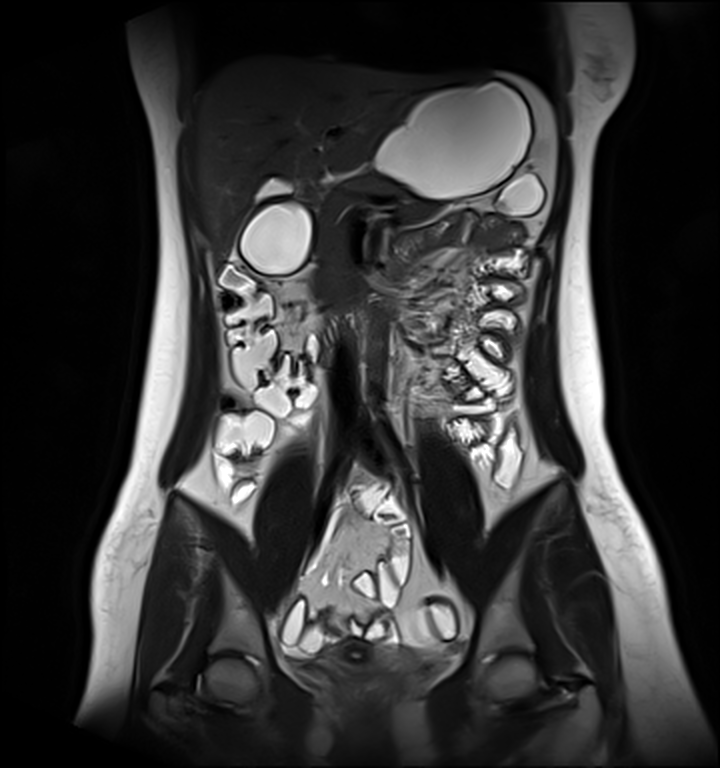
Magnetic resonance enterography at 3 T, coronal T2 HASTE.
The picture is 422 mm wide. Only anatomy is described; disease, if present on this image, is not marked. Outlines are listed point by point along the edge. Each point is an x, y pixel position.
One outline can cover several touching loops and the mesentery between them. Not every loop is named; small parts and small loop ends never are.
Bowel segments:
- Stomach: outline (270, 198) (297, 198) (315, 214) (311, 257) (297, 273) (287, 277) (266, 277) (252, 271) (236, 251) (246, 218) (260, 202); outline (486, 78) (503, 78) (515, 84) (533, 112) (535, 137) (527, 159) (511, 179) (477, 197) (438, 203) (416, 197) (403, 185) (372, 169) (370, 158) (378, 140) (402, 121) (416, 98) (442, 86)
- Duodenum: outline (370, 294) (377, 294) (383, 301) (365, 312) (367, 319) (363, 333) (359, 337) (342, 335) (335, 342) (331, 361) (325, 365) (318, 363) (316, 330) (324, 316) (336, 310) (359, 308); outline (426, 224) (433, 224) (429, 251) (408, 261) (399, 281) (390, 281) (390, 238) (402, 230)
- Small intestine: outline (372, 480) (391, 484) (411, 526) (411, 571) (397, 605) (391, 610) (397, 622) (399, 643) (388, 645) (346, 639) (337, 645) (324, 647) (313, 657) (288, 655) (280, 647) (278, 630) (290, 604) (298, 596) (305, 596) (312, 610) (329, 606) (340, 616) (355, 614) (362, 622) (380, 607) (377, 601) (362, 597) (350, 587) (352, 578) (362, 570) (373, 570) (378, 558) (390, 547) (388, 528) (364, 517) (352, 505) (348, 495) (348, 488) (354, 482); outline (460, 208) (495, 210) (500, 216) (519, 220) (527, 228) (525, 245) (533, 258) (531, 273) (525, 280) (527, 297) (515, 310) (521, 331) (509, 364) (515, 376) (513, 413) (497, 442) (491, 471) (476, 467) (466, 450) (440, 429) (440, 420) (450, 415) (450, 394) (440, 383) (440, 372) (450, 360) (436, 355) (446, 348) (434, 349) (428, 335) (432, 322) (441, 322) (460, 311) (470, 281) (470, 252) (465, 247) (438, 247) (428, 253) (434, 241) (432, 222)
- Cecum: outline (212, 452) (237, 454) (247, 460) (243, 475) (253, 476) (257, 487) (239, 505) (232, 505) (228, 492) (216, 483) (212, 473)
- Ascending colon: outline (222, 390) (235, 392) (248, 406) (275, 418) (277, 431) (273, 443) (257, 459) (212, 451) (216, 402)
- Transverse colon: outline (228, 262) (247, 270) (273, 294) (273, 325) (282, 350) (297, 356) (306, 336) (315, 334) (317, 363) (311, 371) (319, 395) (309, 409) (276, 419) (254, 407) (250, 394) (230, 377) (228, 346) (218, 305) (220, 288) (216, 285) (218, 272); outline (524, 170) (535, 172) (545, 184) (545, 205) (531, 217) (500, 215) (492, 205) (496, 192)
- Descending colon: outline (512, 414) (517, 418) (519, 447) (523, 450) (521, 475) (519, 479) (492, 479) (490, 474) (498, 457) (498, 442)
- Sigmoid colon: outline (426, 596) (445, 596) (455, 604) (459, 635) (429, 649) (412, 649) (402, 643) (398, 624)